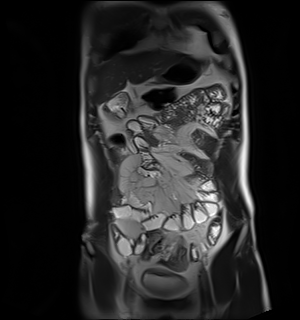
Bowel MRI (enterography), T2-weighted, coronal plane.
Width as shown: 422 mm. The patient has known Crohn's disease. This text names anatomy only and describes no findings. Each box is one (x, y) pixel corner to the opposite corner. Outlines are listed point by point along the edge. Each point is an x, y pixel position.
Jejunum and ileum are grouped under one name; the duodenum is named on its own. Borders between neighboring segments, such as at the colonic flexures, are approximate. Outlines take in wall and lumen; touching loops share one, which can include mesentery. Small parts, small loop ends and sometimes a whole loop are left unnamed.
The slice passes through the stomach, the small intestine on both sides, the ascending colon on the right side, the transverse colon and the sigmoid colon.
The stomach is seen at box (157, 57) to (201, 84).
Small intestine, 4 separate parts: outline 115,133 123,134 125,137 126,147 133,154 127,155 121,162 119,168 119,189 123,192 124,197 129,197 129,190 130,189 141,203 144,204 148,201 151,202 153,216 163,211 167,212 170,216 174,213 179,216 180,205 191,204 193,201 199,199 196,193 199,190 199,186 203,182 198,178 194,183 190,184 182,177 182,176 186,176 193,172 190,162 184,157 177,155 177,153 184,150 187,153 190,152 202,159 210,160 214,166 213,177 217,182 217,191 219,192 221,197 220,200 215,203 218,207 215,215 210,216 208,219 201,223 196,223 189,230 181,231 167,231 162,227 147,231 143,228 140,222 137,222 133,219 113,218 109,211 114,206 110,201 114,174 109,167 111,160 108,155 109,149 106,147 105,143 107,138; outline 113,224 116,225 125,234 128,240 132,239 135,242 139,238 139,234 145,232 145,247 140,255 130,254 123,257 116,251 110,229 111,225; outline 214,83 220,83 224,86 227,96 221,102 226,102 229,105 228,112 223,117 227,121 221,137 218,137 216,131 212,127 204,123 203,118 206,113 205,108 209,103 202,100 196,107 197,112 194,120 189,121 178,128 166,124 159,124 154,128 152,135 160,141 161,145 160,147 155,147 154,145 151,144 151,148 148,151 163,166 164,169 161,175 158,177 152,177 138,173 137,169 142,163 142,158 133,148 128,139 128,136 125,133 126,129 128,128 125,125 126,122 131,119 135,119 139,115 152,116 155,113 160,113 165,107 177,101 183,95 187,94 191,89 205,87; outline 196,128 201,129 213,138 218,139 219,145 213,156 210,157 204,153 191,138 190,135.
The ascending colon is seen at outline 118,92 120,100 120,107 125,113 125,117 119,122 114,122 103,112 102,107.
Transverse colon, 2 separate parts: box (119, 91) to (130, 111); box (141, 87) to (177, 110).
The sigmoid colon lies in 3 separate regions: box (142, 230) to (165, 260); outline 181,246 187,249 185,254 187,266 184,270 176,271 171,269 168,266 157,263 161,259 165,261 167,261 170,257 176,259 178,248; outline 222,207 223,207 222,229 218,237 218,240 214,245 211,245 209,248 208,247 206,251 202,251 197,261 191,261 189,258 190,244 192,243 195,246 199,246 201,243 205,245 208,243 206,238 206,232 209,222 217,215 216,213.